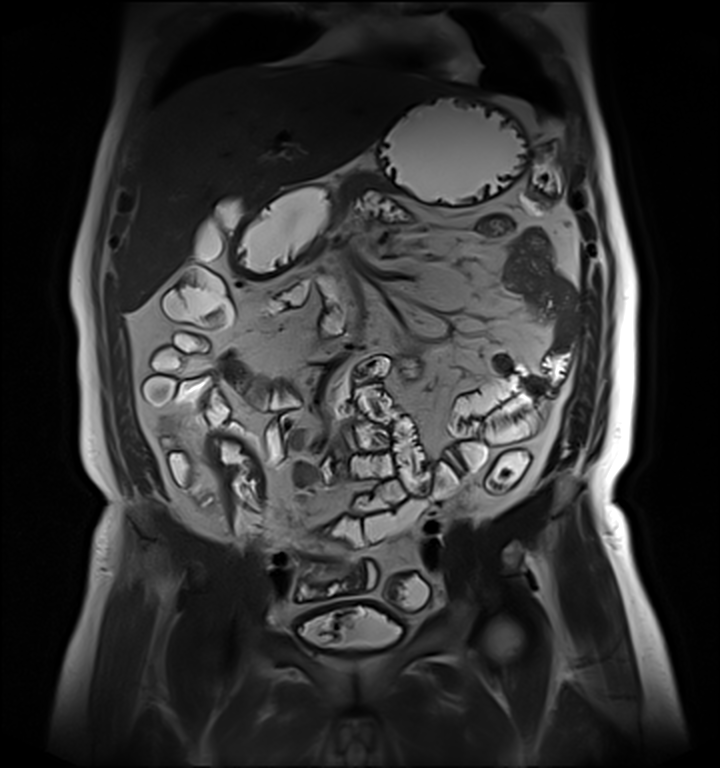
Magnetic resonance enterography at 3 T, coronal T2 HASTE.
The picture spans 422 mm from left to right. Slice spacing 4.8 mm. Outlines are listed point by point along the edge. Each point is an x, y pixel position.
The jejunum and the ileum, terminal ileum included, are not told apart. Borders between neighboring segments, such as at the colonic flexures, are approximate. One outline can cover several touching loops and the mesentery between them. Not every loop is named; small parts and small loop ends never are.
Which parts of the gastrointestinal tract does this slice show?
Seen on this image: the stomach on both sides, the small intestine on both sides, the cecum on the right side, the transverse colon on both sides and the sigmoid colon on both sides.
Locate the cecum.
Outline 168,432 187,450 193,462 195,481 187,491 176,489 166,471 164,454 156,443 158,436.
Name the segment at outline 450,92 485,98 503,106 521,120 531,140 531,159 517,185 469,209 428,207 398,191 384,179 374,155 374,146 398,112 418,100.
Stomach.
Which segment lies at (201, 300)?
Transverse colon.